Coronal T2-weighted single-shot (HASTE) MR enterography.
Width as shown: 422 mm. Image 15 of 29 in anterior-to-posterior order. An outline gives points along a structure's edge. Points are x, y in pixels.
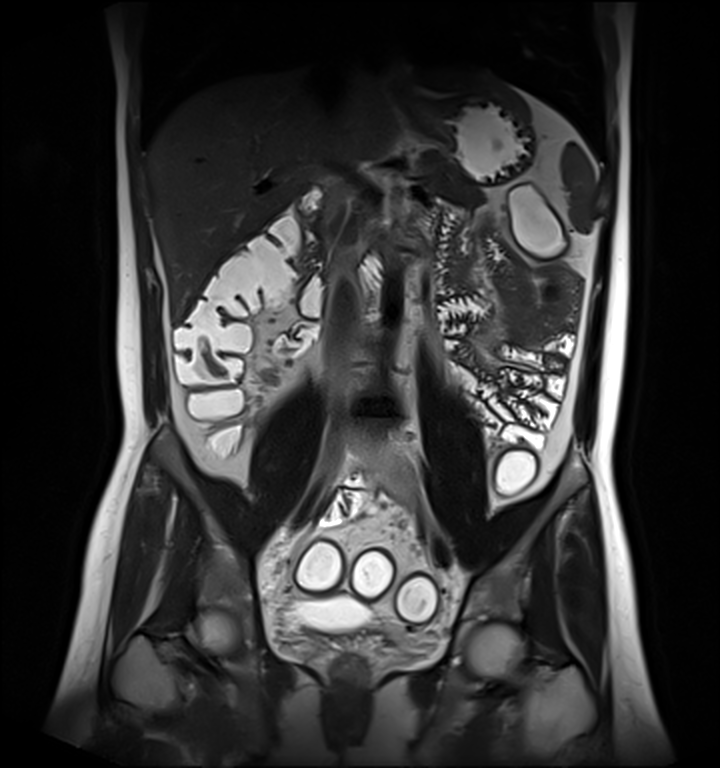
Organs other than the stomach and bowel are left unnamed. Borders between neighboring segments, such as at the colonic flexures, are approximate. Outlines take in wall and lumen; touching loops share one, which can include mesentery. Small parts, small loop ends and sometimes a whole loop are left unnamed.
The slice passes through the stomach to the left of the midline, the duodenum on both sides of the midline, the small intestine (jejunum and ileum) on both sides of the midline, the cecum to the right of the midline, the ascending colon to the right of the midline, the transverse colon to the right of the midline, the descending colon to the left of the midline, the sigmoid colon on both sides of the midline and the rectum.
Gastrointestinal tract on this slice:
- Stomach: outline 472,98 519,100 527,106 537,136 537,155 527,171 499,185 480,185 460,169 443,143 428,135 438,116
- Duodenum: outline 310,184 323,186 327,196 319,217 307,224 321,238 325,256 327,305 319,323 304,321 294,305 294,298 302,285 302,274 294,263 302,255 302,226 292,204; outline 372,246 381,248 385,254 385,277 379,299 370,309 356,285 354,270 360,256; outline 434,200 441,200 455,212 455,221 449,222 449,229 431,247 422,243 419,235 415,236 413,243 400,241 408,231 412,214 427,208
- Small intestine (jejunum and ileum): outline 300,320 321,326 317,341 291,363 276,361 268,353 268,342; outline 356,470 363,474 367,489 373,496 369,511 339,527 318,527 316,518 322,506 342,478; outline 454,208 471,212 474,228 491,224 530,266 567,264 583,278 577,343 567,374 565,399 539,451 527,445 490,445 482,435 478,414 448,375 442,336 432,309 430,270 434,246 460,223, minus the area inside outline 546,290 551,290 553,292 553,299 548,301 544,297
- Cecum: outline 234,422 245,424 243,443 235,455 222,459 208,449 206,438
- Ascending colon: outline 264,232 277,253 293,262 297,283 291,299 279,309 262,307 249,318 255,343 245,356 245,409 237,421 206,437 206,432 186,413 184,390 174,379 170,330 186,315 218,266
- Transverse colon: outline 284,208 295,212 301,226 301,255 295,261 278,253 276,244 268,235 270,220 281,216
- Descending colon: outline 512,446 533,450 539,456 539,473 521,493 500,497 492,487 492,468 496,456; outline 524,180 535,182 561,216 571,238 571,247 563,257 536,261 514,243 506,215 506,192
- Sigmoid colon: outline 318,536 331,538 341,546 348,570 356,554 366,548 381,546 389,550 397,564 389,591 375,603 364,603 352,595 346,575 329,595 302,593 292,581 292,570 302,550; outline 416,570 431,574 441,588 439,613 427,625 419,627 400,621 392,607 398,584
- Rectum: outline 346,652 365,656 371,666 369,685 355,693 336,691 328,679 332,660